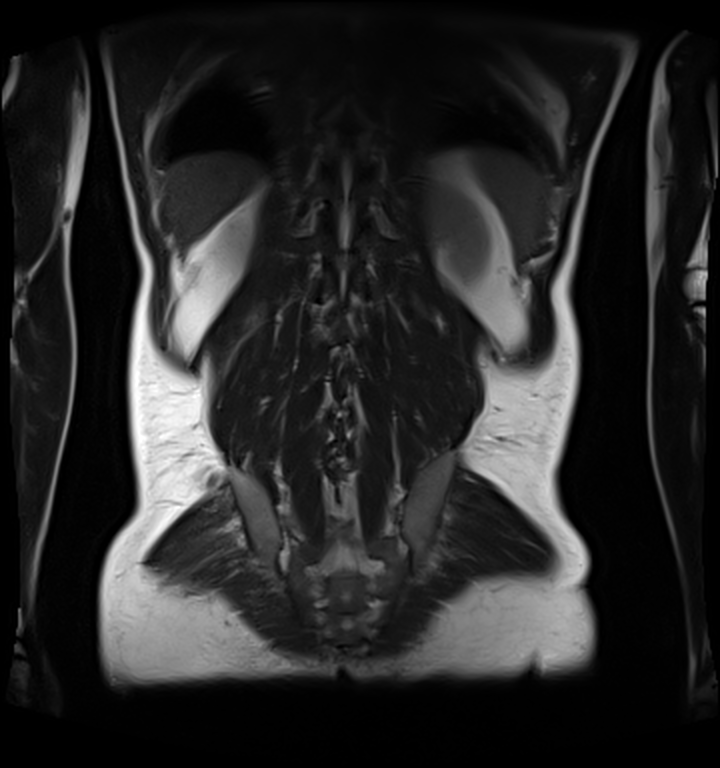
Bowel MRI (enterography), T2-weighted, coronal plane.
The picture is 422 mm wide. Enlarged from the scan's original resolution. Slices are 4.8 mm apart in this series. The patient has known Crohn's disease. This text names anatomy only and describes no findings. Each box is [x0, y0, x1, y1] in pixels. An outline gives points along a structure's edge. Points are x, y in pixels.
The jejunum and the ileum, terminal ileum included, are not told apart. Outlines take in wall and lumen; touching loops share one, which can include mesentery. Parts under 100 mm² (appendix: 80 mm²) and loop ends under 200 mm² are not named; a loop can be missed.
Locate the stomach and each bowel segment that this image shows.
This image shows no part of the stomach, small intestine, colon or rectum.